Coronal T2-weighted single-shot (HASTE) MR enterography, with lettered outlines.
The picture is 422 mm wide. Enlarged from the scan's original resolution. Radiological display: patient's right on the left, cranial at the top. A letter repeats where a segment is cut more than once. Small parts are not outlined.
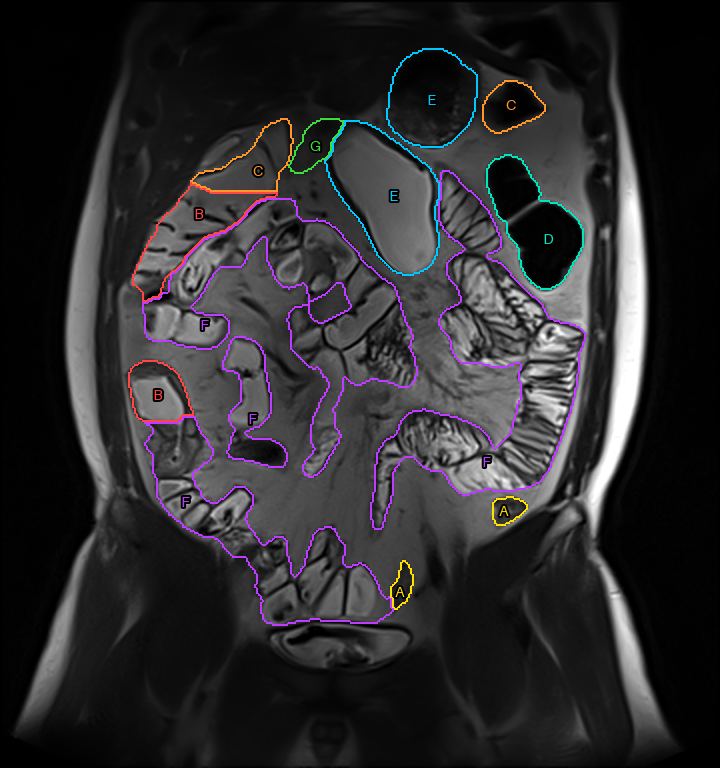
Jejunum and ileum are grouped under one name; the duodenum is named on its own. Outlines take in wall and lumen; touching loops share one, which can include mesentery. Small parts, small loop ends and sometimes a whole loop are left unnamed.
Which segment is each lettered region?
A: sigmoid colon
B: ascending colon
C: transverse colon
D: descending colon
E: stomach
F: small bowel
G: duodenum